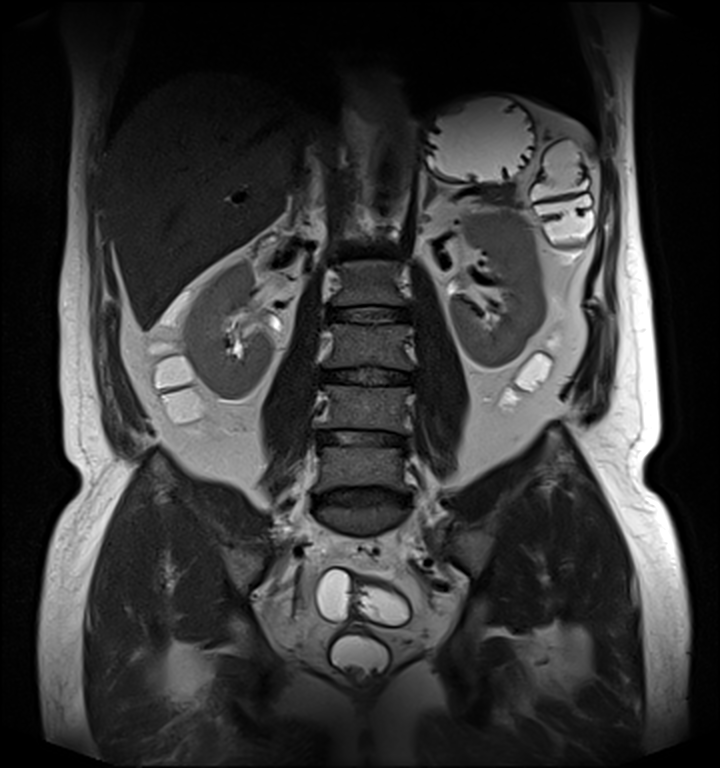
Magnetic resonance enterography at 3 T, coronal T2 HASTE.
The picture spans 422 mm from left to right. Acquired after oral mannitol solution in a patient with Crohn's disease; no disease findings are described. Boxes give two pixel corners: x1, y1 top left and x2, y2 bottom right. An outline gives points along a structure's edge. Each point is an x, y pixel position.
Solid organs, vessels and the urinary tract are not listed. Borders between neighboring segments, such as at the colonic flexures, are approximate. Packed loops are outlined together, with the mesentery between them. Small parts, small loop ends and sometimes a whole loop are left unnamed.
The slice passes through the stomach to the left of the midline, the ascending colon to the right of the midline, the transverse colon to the left of the midline, the descending colon to the left of the midline, the sigmoid colon and the rectum.
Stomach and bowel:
- Stomach: box x1=424 y1=94 x2=535 y2=187
- Ascending colon: box x1=146 y1=340 x2=207 y2=433; outline 184,288 189,288 191,295 187,307 173,320 175,325 154,327 152,322 160,319 164,308
- Transverse colon: box x1=538 y1=138 x2=589 y2=175
- Descending colon: outline 556,324 563,326 563,335 559,349 553,354 553,375 539,384 539,389 523,407 509,411 496,407 494,402 500,388; box x1=526 y1=172 x2=599 y2=265
- Sigmoid colon: box x1=314 y1=564 x2=357 y2=629
- Rectum: outline 358,574 393,582 407,594 413,606 413,617 403,627 369,628 385,640 393,654 385,677 374,681 369,689 358,689 349,677 326,663 330,636 352,615